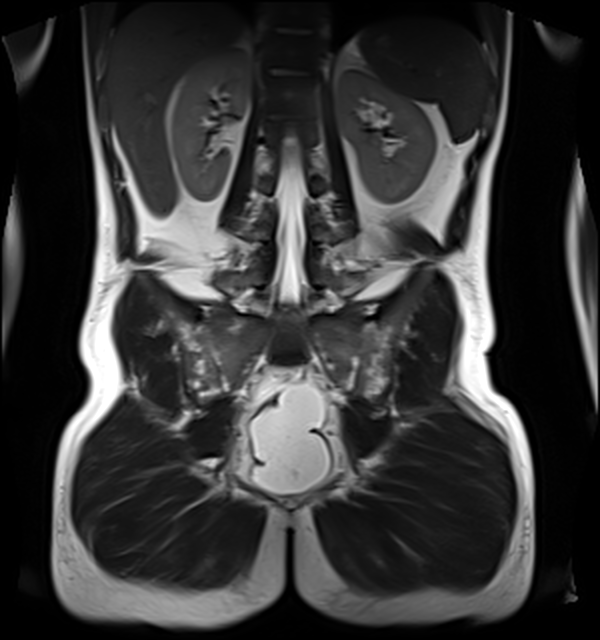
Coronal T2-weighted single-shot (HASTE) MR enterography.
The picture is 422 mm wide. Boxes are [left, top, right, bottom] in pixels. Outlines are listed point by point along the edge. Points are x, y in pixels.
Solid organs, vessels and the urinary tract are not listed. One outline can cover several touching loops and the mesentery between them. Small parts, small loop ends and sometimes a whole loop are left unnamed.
The sigmoid colon occupies outline 270,370 289,374 289,385 255,407 248,405 248,392.
The rectum is seen at box [246, 378, 333, 495].